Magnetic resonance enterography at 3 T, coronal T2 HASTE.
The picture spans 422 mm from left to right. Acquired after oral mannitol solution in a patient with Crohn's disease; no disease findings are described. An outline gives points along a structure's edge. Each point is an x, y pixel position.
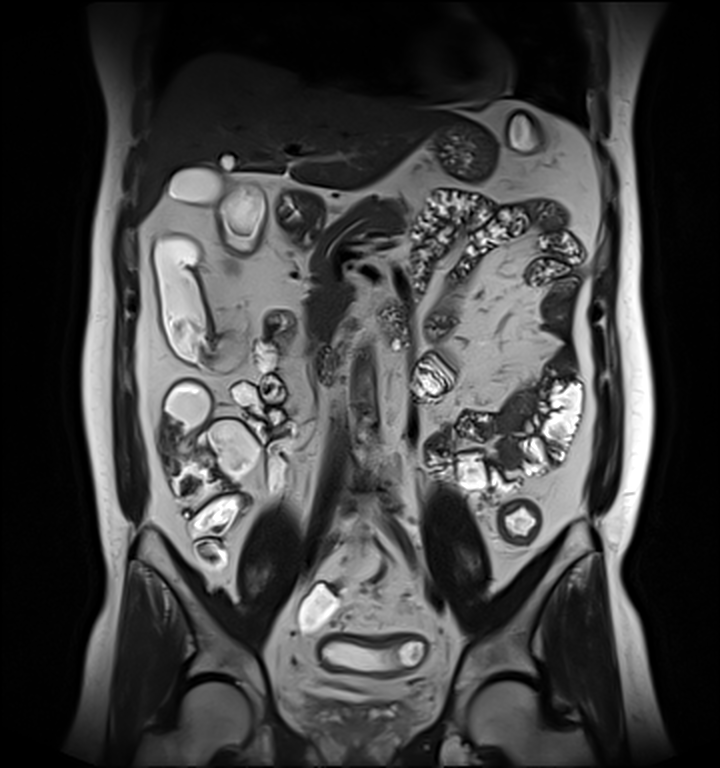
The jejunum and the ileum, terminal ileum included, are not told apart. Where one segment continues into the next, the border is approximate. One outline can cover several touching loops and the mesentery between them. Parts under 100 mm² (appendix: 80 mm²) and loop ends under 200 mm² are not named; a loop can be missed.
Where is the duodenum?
Outline 320,348 327,348 339,356 339,365 327,379 320,379 312,363; outline 428,240 445,251 433,264 429,285 411,312 409,343 394,351 388,347 380,331 378,310 390,300 405,302 408,299 412,244 423,246.
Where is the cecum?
Outline 162,438 185,438 198,450 207,452 223,476 225,489 199,509 188,511 184,500 174,497 168,489 156,451.
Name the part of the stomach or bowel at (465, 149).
Stomach.
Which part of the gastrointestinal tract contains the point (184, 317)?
Transverse colon.
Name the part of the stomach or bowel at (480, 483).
Small intestine.
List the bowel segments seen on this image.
The slice passes through the stomach on both sides, the duodenum, the small intestine on both sides, the cecum on the right side, the ascending colon on the right side, the transverse colon on both sides and the sigmoid colon.